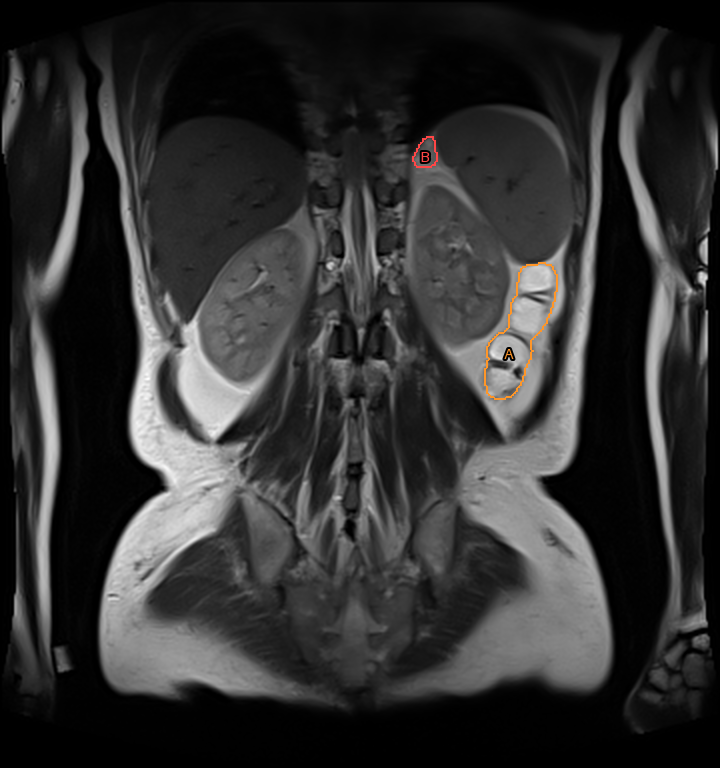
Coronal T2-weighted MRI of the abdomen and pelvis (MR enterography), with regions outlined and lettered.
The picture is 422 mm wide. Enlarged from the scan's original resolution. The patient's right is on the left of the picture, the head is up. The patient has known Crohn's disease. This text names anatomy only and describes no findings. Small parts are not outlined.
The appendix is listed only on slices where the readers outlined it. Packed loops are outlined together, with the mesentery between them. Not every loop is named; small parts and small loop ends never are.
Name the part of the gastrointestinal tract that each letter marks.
A: descending colon
B: stomach